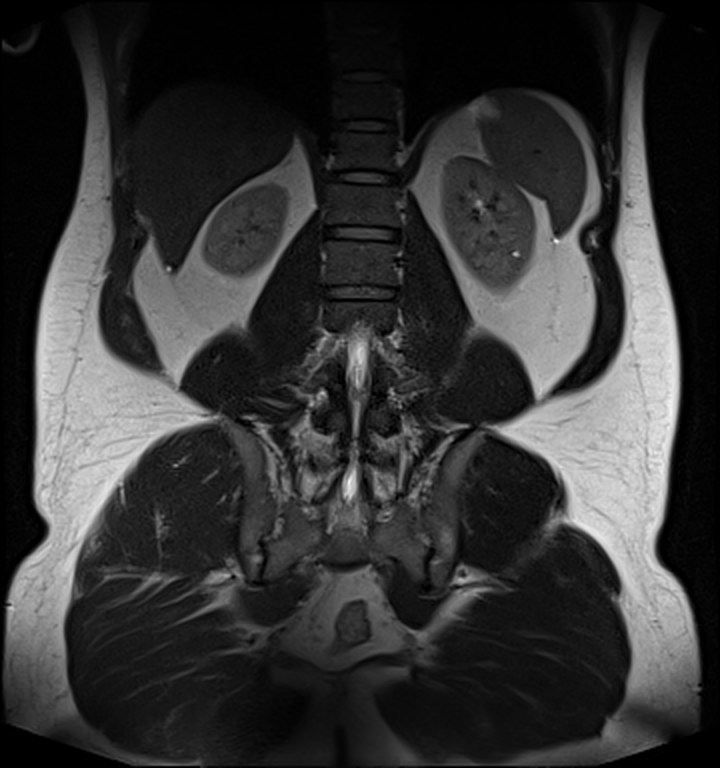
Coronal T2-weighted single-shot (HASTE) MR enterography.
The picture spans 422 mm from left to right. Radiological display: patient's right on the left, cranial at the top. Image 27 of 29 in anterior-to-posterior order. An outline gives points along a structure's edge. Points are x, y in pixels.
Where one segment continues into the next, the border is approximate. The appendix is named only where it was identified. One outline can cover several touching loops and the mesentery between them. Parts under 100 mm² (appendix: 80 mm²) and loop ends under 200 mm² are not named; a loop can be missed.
This slice shows the rectum.
The rectum occupies outline 350,600 365,600 373,635 363,645 332,655 328,648 334,639 334,620.